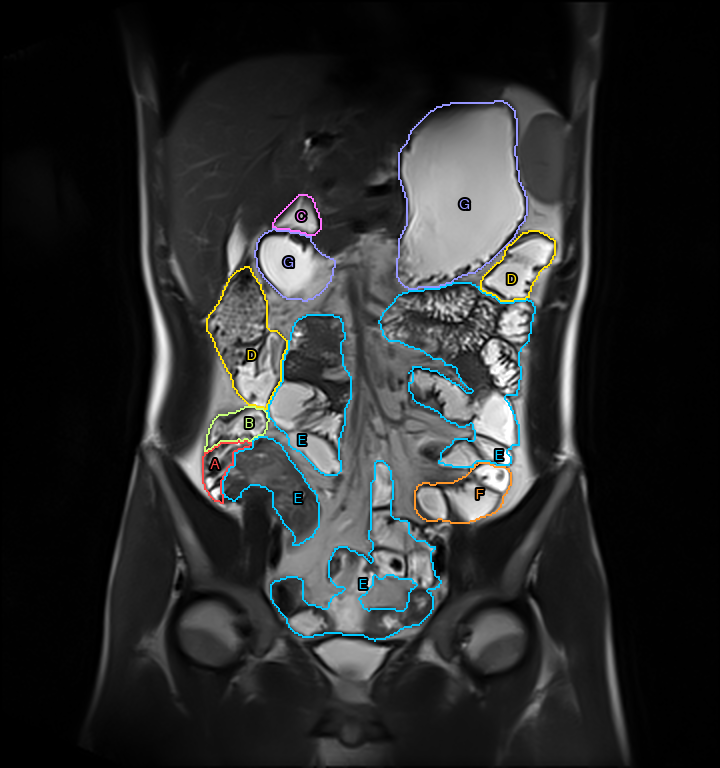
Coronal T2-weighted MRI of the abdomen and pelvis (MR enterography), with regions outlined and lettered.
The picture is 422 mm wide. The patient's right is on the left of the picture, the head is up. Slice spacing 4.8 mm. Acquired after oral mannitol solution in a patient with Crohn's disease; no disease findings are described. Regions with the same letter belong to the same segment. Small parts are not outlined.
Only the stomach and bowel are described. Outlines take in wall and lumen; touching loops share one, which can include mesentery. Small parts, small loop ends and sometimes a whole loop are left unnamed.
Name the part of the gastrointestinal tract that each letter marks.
A: cecum
B: ascending colon
C: duodenum
D: transverse colon
E: small intestine
F: sigmoid colon
G: stomach